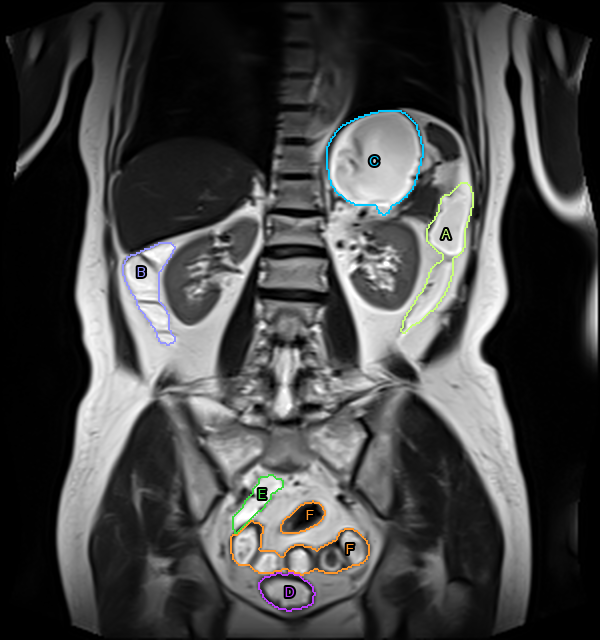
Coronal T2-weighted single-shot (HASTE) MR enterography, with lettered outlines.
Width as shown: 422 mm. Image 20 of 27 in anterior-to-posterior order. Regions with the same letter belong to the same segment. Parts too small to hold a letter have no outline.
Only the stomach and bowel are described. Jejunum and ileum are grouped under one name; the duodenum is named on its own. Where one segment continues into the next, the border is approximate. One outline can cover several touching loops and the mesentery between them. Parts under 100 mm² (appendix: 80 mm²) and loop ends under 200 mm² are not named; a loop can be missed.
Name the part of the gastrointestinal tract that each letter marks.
A: descending colon
B: ascending colon
C: stomach
D: rectum
E: jejunum/ileum
F: sigmoid colon